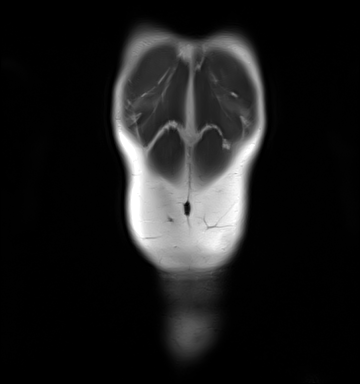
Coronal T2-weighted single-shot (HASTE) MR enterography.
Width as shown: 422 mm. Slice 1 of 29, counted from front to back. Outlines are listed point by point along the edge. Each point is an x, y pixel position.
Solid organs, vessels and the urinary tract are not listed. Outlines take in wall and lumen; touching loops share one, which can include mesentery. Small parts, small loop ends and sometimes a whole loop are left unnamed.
None of the segments from stomach to rectum is seen here.